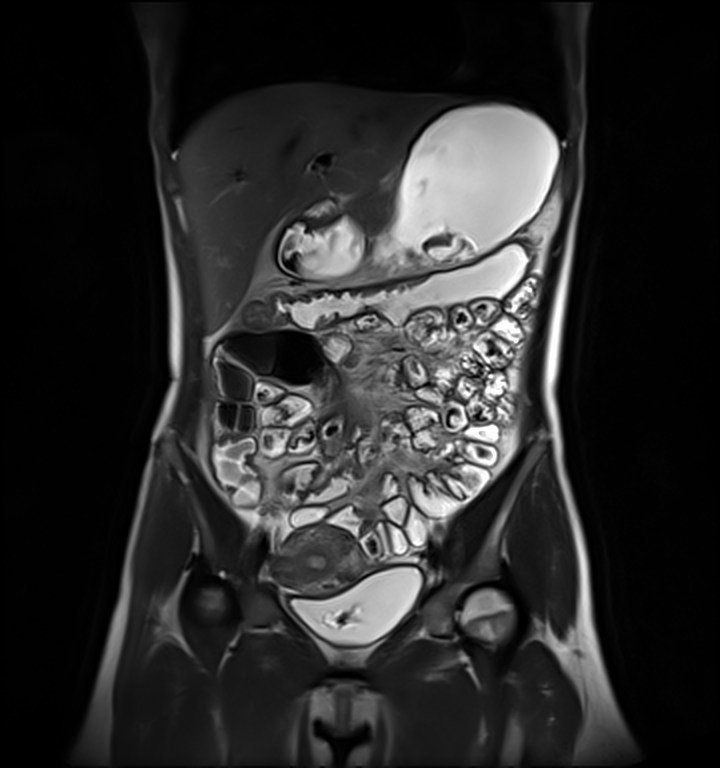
Coronal T2-weighted MRI of the abdomen and pelvis (MR enterography).
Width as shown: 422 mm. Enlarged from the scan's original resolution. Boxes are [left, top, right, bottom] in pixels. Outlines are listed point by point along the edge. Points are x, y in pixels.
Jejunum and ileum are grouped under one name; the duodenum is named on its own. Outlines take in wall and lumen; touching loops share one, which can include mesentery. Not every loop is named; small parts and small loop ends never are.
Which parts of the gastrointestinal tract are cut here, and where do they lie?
The stomach occupies outline 482,100 513,102 539,112 555,128 561,142 561,161 553,189 539,215 523,231 475,261 420,267 393,279 358,273 335,281 298,281 276,267 272,255 274,240 280,228 296,216 321,222 336,214 347,214 368,236 373,238 383,232 392,219 402,164 420,128 450,106.
The duodenum lies at box [300, 196, 339, 221].
The small intestine (jejunum and ileum) occupies outline 528,274 537,276 539,283 531,315 525,322 525,339 511,372 513,421 501,430 497,442 499,459 483,489 451,515 436,517 437,523 423,547 377,563 368,561 349,535 325,523 292,531 286,514 302,501 308,488 315,488 326,479 330,468 317,455 268,459 260,451 252,401 256,380 307,396 313,402 313,417 320,422 326,416 343,414 348,432 352,426 363,424 377,434 384,416 416,403 409,391 388,381 388,368 413,356 433,370 442,358 422,349 397,329 389,333 372,331 356,333 351,357 336,367 324,351 322,334 316,330 327,330 336,322 347,322 368,312 377,312 394,328 403,328 418,310 449,310 480,300 503,302, excluding the area inside outline 338,440 343,440 343,445 339,449 334,445 and outline 388,452 419,454 431,467 421,475 408,473 403,487 395,473 384,471 379,478 377,513 364,511 355,503 332,507 356,485 380,454.
The transverse colon is seen at outline 514,238 529,238 535,259 527,277 501,301 480,299 449,309 418,309 403,327 394,327 377,311 336,321 321,331 306,331 293,321 270,321 257,331 238,325 248,302 278,288 299,294 370,282 395,282 475,262.
Sigmoid colon, 2 separate parts: outline 272,330 321,334 323,351 335,371 325,385 320,385 286,383 273,375 256,375 247,365 243,366 253,382 249,403 255,412 255,425 247,435 259,442 259,451 251,461 263,474 263,499 253,509 244,509 214,481 206,461 210,412 216,403 214,374 208,362 210,350 218,347 224,334 261,334; outline 312,456 321,460 319,475 301,494 301,501 286,513 288,504 276,493 276,474 290,462.